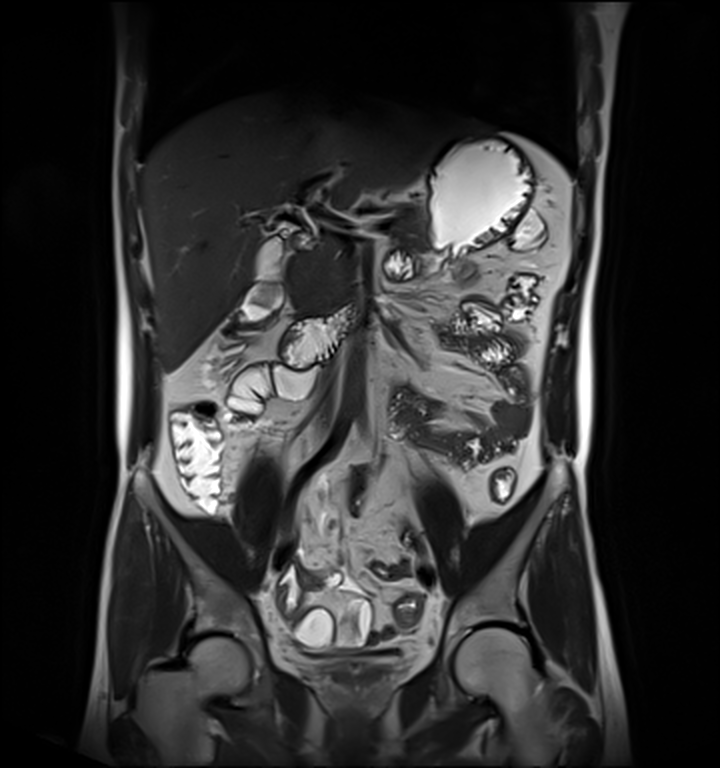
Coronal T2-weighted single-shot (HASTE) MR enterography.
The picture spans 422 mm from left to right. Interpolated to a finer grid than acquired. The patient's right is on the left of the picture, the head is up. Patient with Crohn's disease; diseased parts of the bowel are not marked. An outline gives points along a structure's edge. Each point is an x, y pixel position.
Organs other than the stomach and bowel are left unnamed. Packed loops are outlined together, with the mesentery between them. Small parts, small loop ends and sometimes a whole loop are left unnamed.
The slice passes through the stomach to the left of the midline, the duodenum on both sides of the midline, the small intestine on both sides of the midline, the ascending colon to the right of the midline, the transverse colon on both sides of the midline, the descending colon to the left of the midline and the sigmoid colon.
The stomach lies at outline (484, 134) (505, 136) (525, 152) (537, 176) (535, 195) (503, 239) (451, 264) (453, 279) (444, 281) (426, 275) (424, 258) (430, 251) (426, 176) (446, 146).
The duodenum lies in 3 separate regions: outline (342, 304) (359, 304) (369, 315) (329, 361) (309, 367) (290, 367) (280, 361) (278, 340) (288, 324) (300, 316) (329, 314); outline (302, 226) (313, 228) (319, 236) (317, 245) (309, 251) (292, 249) (284, 241) (290, 232); outline (394, 246) (417, 254) (423, 262) (423, 273) (401, 283) (388, 281) (382, 275) (382, 256).
The small intestine appears in 6 parts: outline (278, 358) (290, 368) (321, 366) (311, 395) (301, 401) (272, 397) (263, 414) (273, 424) (269, 431) (238, 429) (224, 423) (220, 416) (234, 370) (240, 364); outline (294, 558) (314, 572) (330, 568) (345, 572) (369, 594) (375, 612) (373, 627) (379, 630) (389, 624) (397, 633) (361, 649) (330, 647) (310, 651) (296, 643) (274, 597) (278, 576), not counting the area inside outline (324, 588) (349, 594) (347, 605) (339, 617) (323, 605) (304, 607) (304, 596) (308, 592) (317, 592); outline (400, 558) (409, 558) (411, 562) (413, 569) (409, 577) (384, 581) (368, 569) (372, 560) (395, 564); outline (470, 294) (479, 294) (492, 302) (507, 296) (539, 303) (529, 321) (511, 324) (529, 340) (521, 358) (531, 382) (529, 433) (515, 453) (462, 471) (441, 461) (428, 461) (407, 441) (394, 441) (388, 435) (388, 398) (394, 386) (411, 384) (424, 396) (441, 400) (445, 413) (431, 425) (449, 432) (471, 428) (470, 412) (489, 416) (490, 406) (506, 397) (493, 373) (465, 355) (442, 349) (434, 337) (432, 322) (447, 320) (458, 302); outline (406, 592) (421, 592) (427, 598) (423, 621) (411, 629) (398, 627) (392, 617) (394, 600); outline (456, 260) (465, 260) (477, 266) (477, 277) (471, 283) (462, 285) (454, 279) (452, 264).
The ascending colon is seen at outline (202, 398) (217, 404) (219, 427) (225, 434) (221, 454) (223, 503) (215, 513) (204, 513) (182, 491) (168, 441) (170, 408).
Transverse colon, 3 separate parts: outline (274, 236) (283, 242) (283, 255) (273, 277) (283, 288) (285, 305) (273, 325) (255, 334) (229, 379) (215, 387) (206, 387) (200, 377) (204, 352) (220, 324) (238, 307) (244, 292) (254, 283) (256, 258) (262, 246); outline (528, 208) (539, 212) (549, 235) (541, 249) (514, 253) (506, 247) (504, 240); outline (518, 270) (533, 270) (541, 278) (535, 290) (539, 296) (537, 303) (506, 295) (506, 282).
Descending colon: outline (502, 466) (511, 466) (517, 472) (517, 485) (509, 501) (500, 505) (490, 499) (488, 480) (490, 474).
Sigmoid colon: outline (356, 464) (369, 464) (371, 475) (363, 492) (361, 513) (359, 517) (352, 517) (348, 509) (348, 472) (350, 466).